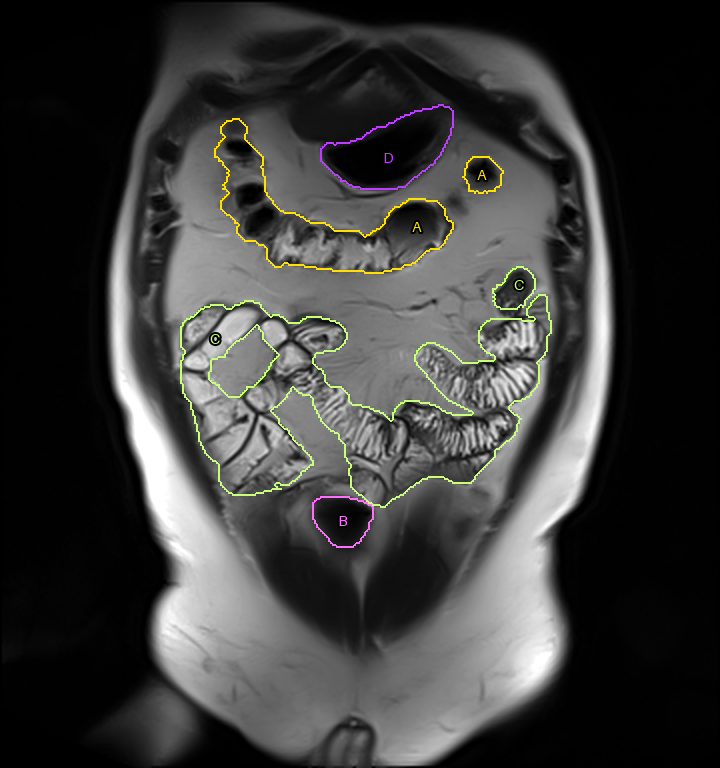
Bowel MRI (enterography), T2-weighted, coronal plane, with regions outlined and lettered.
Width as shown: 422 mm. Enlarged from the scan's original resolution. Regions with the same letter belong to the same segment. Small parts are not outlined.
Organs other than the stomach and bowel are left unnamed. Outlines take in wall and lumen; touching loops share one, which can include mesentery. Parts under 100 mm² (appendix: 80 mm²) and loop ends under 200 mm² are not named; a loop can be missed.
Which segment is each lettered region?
A: transverse colon
B: sigmoid colon
C: small intestine (jejunum and ileum)
D: stomach